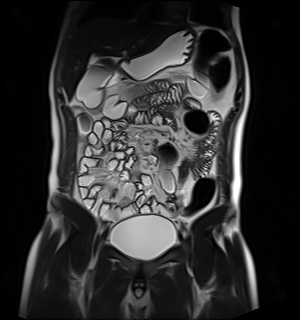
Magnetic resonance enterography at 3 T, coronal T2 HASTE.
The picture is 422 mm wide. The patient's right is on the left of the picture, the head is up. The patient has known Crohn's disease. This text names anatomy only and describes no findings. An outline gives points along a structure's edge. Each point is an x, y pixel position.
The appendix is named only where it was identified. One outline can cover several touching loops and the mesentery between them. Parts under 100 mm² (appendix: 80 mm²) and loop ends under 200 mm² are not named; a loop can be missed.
This slice shows the stomach on both sides of the midline, the small intestine on both sides of the midline, the cecum on the patient's right, the ascending colon on the patient's right, the transverse colon on both sides of the midline, the descending colon on the patient's left and the sigmoid colon.
The stomach is seen at outline 188,29 194,29 197,34 194,40 193,54 183,65 167,67 161,70 154,77 143,81 135,81 118,70 119,59 132,57 146,51 151,51 170,34.
The small intestine appears in 3 parts: outline 155,78 169,78 171,83 182,83 186,87 185,89 187,92 184,94 184,97 193,97 199,101 202,106 202,110 193,107 185,110 182,101 180,100 172,113 177,125 177,130 175,132 170,128 168,134 166,130 146,127 134,121 131,121 124,129 124,131 127,137 126,145 135,150 135,159 131,166 131,178 134,182 141,174 142,161 140,155 142,153 154,153 158,158 158,162 153,168 150,169 150,195 153,196 169,209 173,205 171,204 173,203 169,202 167,199 169,196 175,196 176,198 179,197 183,203 186,205 189,204 189,205 184,207 177,216 174,217 162,216 153,213 138,214 136,212 121,220 113,222 111,220 103,219 97,214 95,214 91,209 89,209 83,202 77,177 79,173 78,168 84,156 85,146 88,141 88,135 93,129 95,122 103,117 106,117 110,120 119,120 124,116 128,112 126,109 127,106 136,98 147,93 144,82, minus the area inside outline 109,152 112,152 114,155 108,159 106,164 107,169 111,172 115,172 118,178 126,186 132,185 134,188 132,198 130,200 127,196 124,195 119,204 114,204 115,202 110,200 106,201 98,195 104,185 102,183 92,184 95,176 88,172 88,168 90,166 100,164 101,161 97,158 99,155 105,155; outline 114,188 117,190 117,193 113,197 111,197 108,195; outline 210,110 217,112 221,118 221,132 224,140 217,147 219,148 217,154 211,159 211,166 208,173 204,177 194,182 190,171 192,169 194,157 198,152 198,147 195,141 203,138 210,131 210,120 206,112.
The cecum is seen at outline 86,128 87,128 90,132 81,142 80,142 77,139 77,133 80,129 85,129.
The ascending colon occupies outline 93,64 104,67 111,71 111,74 103,86 101,111 94,115 91,114 87,109 85,110 94,120 92,129 90,130 87,127 78,129 78,125 70,107 78,105 85,108 83,103 76,99 75,89 87,68.
The transverse colon appears in 2 parts: outline 106,56 115,57 117,60 116,90 118,94 120,95 120,99 124,100 127,104 124,115 119,119 110,119 106,116 104,116 102,113 104,86 111,76 112,71 100,64 93,63 97,57; outline 206,28 213,28 224,34 229,39 231,50 229,52 221,51 209,63 207,68 209,72 209,92 202,100 198,100 188,93 186,89 187,87 185,85 185,78 188,76 194,78 195,71 193,69 193,60 196,56 200,34.
Descending colon: outline 222,55 230,55 232,78 228,87 219,94 215,93 212,88 208,68 209,65 212,65 216,61 217,57 220,57.
The sigmoid colon appears in 3 parts: outline 165,141 173,143 178,152 177,159 172,168 176,183 179,176 178,168 182,160 187,157 191,160 192,165 186,183 181,189 176,190 173,195 169,195 163,191 158,182 158,166 161,158 157,148; outline 205,177 212,177 215,180 215,192 213,198 209,203 202,207 196,214 191,216 181,215 179,213 184,208 190,205 190,196 193,185; outline 193,108 205,112 209,120 210,125 208,130 202,136 190,132 183,122 182,116 184,111.